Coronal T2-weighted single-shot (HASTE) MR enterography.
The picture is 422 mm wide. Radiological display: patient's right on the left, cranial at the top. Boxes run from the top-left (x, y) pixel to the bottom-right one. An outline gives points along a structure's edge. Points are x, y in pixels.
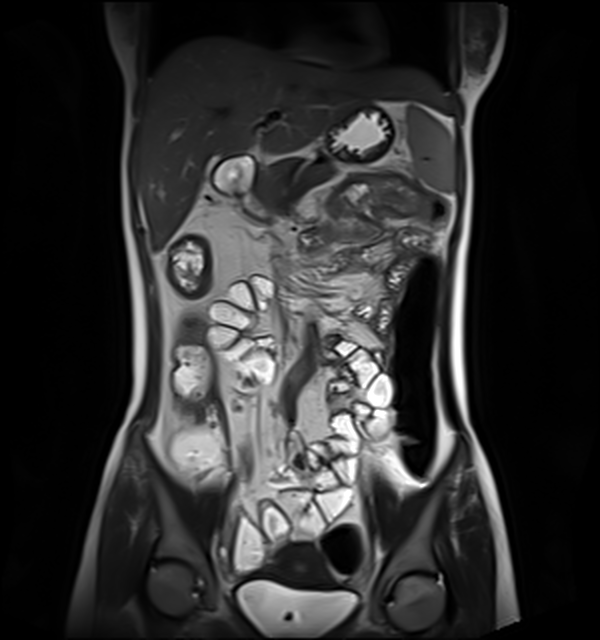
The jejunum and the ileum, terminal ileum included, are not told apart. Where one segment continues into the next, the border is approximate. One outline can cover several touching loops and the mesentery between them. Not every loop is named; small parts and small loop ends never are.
This slice shows the stomach, the duodenum on the right side, the small bowel on both sides, the ascending colon on the right side, the transverse colon on both sides, the descending colon on the left side and the sigmoid colon.
Stomach: box (326, 104) to (395, 163).
Duodenum: box (212, 152) to (257, 195).
The small bowel lies in 3 separate regions: box (166, 404) to (231, 485); box (206, 274) to (277, 393); outline 380,218 390,226 405,226 417,220 424,230 435,232 431,253 417,260 403,284 401,299 391,322 393,345 387,371 393,386 393,429 381,443 366,441 363,444 351,505 321,535 308,537 294,531 289,537 267,546 257,569 236,573 230,567 230,540 234,535 236,510 241,508 249,512 260,525 260,500 274,497 274,492 268,487 268,478 276,466 286,461 288,430 295,428 306,444 323,440 332,433 328,425 332,408 326,401 326,382 334,375 334,370 320,363 320,340 328,332 339,332 344,338 366,348 378,345 376,336 363,321 354,317 352,308 360,302 378,303 384,293 384,280 379,273 334,273 316,279 311,293 300,297 293,311 282,305 278,282 291,278 294,272 304,268 321,268 330,261 332,252 342,247 342,242 336,239 319,251 304,251 298,245 298,234 302,230 329,226 338,234 345,234 356,222, excluding the area inside outline 382,244 387,244 387,251 384,251 383,253 376,253 376,248 378,246 381,246.
The ascending colon lies at box (170, 316) to (221, 407).
The transverse colon appears in 2 parts: box (164, 234) to (213, 299); box (326, 170) to (451, 231).
The descending colon is seen at box (390, 252) to (443, 475).
The sigmoid colon lies at box (320, 524) to (365, 575).